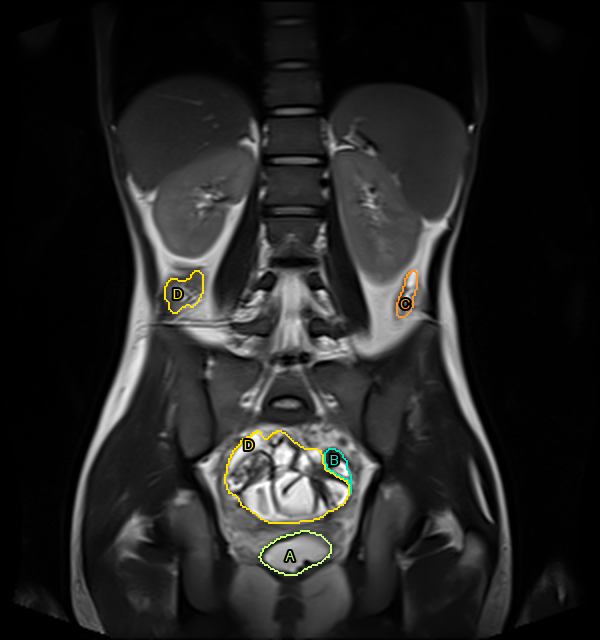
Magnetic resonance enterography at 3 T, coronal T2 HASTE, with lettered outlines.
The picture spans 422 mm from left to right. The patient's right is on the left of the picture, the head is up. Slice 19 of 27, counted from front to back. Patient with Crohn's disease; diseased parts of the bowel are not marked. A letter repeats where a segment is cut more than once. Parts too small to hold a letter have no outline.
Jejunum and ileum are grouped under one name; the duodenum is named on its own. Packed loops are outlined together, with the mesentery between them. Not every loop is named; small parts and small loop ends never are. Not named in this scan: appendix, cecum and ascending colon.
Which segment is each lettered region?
A: rectum
B: sigmoid colon
C: descending colon
D: small intestine